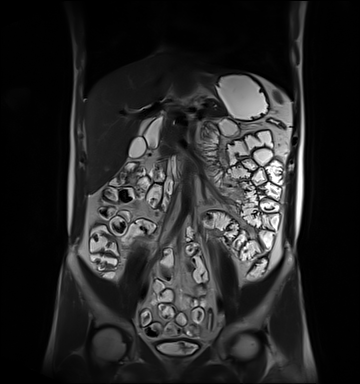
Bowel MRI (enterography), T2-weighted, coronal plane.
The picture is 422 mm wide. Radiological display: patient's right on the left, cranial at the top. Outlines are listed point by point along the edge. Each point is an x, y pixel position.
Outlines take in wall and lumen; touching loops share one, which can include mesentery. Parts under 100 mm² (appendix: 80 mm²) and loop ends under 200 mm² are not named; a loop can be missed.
This slice shows the stomach on the left side, the duodenum on both sides, the small intestine (jejunum and ileum) on both sides, the cecum on the right side, the ascending colon on the right side, the transverse colon on both sides, the descending colon on the left side and the sigmoid colon on the left side.
{"stomach": "outline (228, 73) (245, 73) (256, 78) (261, 83) (267, 94) (270, 106) (264, 116) (253, 121) (243, 122) (228, 115) (224, 106) (213, 92) (213, 85) (217, 79) (221, 75)", "duodenum": "outline (159, 114) (163, 115) (159, 143) (156, 148) (150, 149) (143, 137) (143, 133) (149, 123); outline (173, 154) (181, 157) (181, 164) (176, 169) (169, 171) (166, 167) (166, 159); outline (205, 121) (210, 121) (214, 124) (208, 141) (203, 141) (200, 138) (200, 129)", "small intestine (jejunum and ileum)": "outline (159, 160) (167, 171) (174, 176) (174, 188) (168, 209) (166, 211) (153, 209) (144, 199) (117, 204) (119, 209) (125, 209) (130, 213) (132, 221) (143, 217) (156, 224) (156, 230) (151, 235) (137, 237) (128, 245) (124, 245) (114, 235) (107, 222) (102, 219) (98, 212) (101, 193) (121, 170) (131, 172) (139, 164) (148, 169); outline (188, 226) (192, 227) (194, 231) (194, 238) (199, 244) (204, 263) (209, 273) (209, 279) (206, 284) (205, 316) (199, 325) (199, 334) (193, 337) (183, 332) (174, 335) (170, 332) (163, 331) (157, 336) (149, 336) (139, 323) (139, 313) (141, 310) (147, 308) (151, 312) (152, 319) (163, 325) (168, 321) (159, 315) (152, 290) (154, 278) (161, 275) (159, 261) (166, 247) (170, 247) (174, 255) (173, 266) (169, 269) (171, 279) (165, 283) (168, 288) (174, 291) (174, 303) (178, 304) (179, 297) (183, 294) (195, 295) (196, 283) (188, 267) (190, 258) (184, 251) (186, 244) (185, 229), minus the area inside outline (186, 309) (189, 309) (189, 310) (190, 311) (190, 319) (191, 320) (191, 323) (189, 323) (189, 319) (188, 318) (186, 313) (184, 311) (184, 310) (185, 310); outline (222, 118) (229, 118) (239, 126) (239, 132) (234, 136) (223, 136) (221, 134) (219, 136) (218, 155) (224, 168) (234, 165) (241, 158) (247, 157) (255, 150) (261, 148) (272, 150) (273, 154) (283, 164) (283, 186) (279, 211) (280, 223) (275, 232) (274, 243) (270, 251) (259, 256) (252, 262) (242, 262) (234, 256) (218, 240) (220, 232) (216, 229) (207, 229) (202, 224) (205, 212) (217, 209) (227, 212) (242, 228) (253, 231) (253, 228) (247, 224) (237, 210) (232, 206) (233, 199) (240, 195) (241, 190) (235, 186) (217, 187) (208, 176) (210, 164) (203, 154) (204, 142) (211, 139) (212, 131) (217, 121)", "cecum": "outline (88, 249) (98, 249) (107, 255) (109, 262) (118, 262) (115, 270) (115, 276) (112, 279) (107, 279) (100, 275) (89, 258)", "ascending colon": "outline (97, 220) (105, 223) (113, 234) (118, 245) (118, 261) (109, 261) (108, 255) (98, 248) (88, 248) (89, 228)", "transverse colon": "outline (130, 161) (137, 161) (138, 164) (133, 170) (127, 171) (124, 167) (126, 163); outline (260, 129) (269, 129) (272, 132) (273, 149) (268, 147) (257, 148) (251, 154) (241, 157) (234, 164) (230, 164) (225, 151) (226, 144) (233, 139) (241, 137) (247, 132); outline (269, 117) (280, 120) (285, 124) (286, 128) (279, 128) (266, 122) (266, 119)", "descending colon": "outline (268, 252) (269, 252) (268, 265) (263, 274) (253, 280) (248, 280) (246, 278) (248, 270) (259, 257)", "sigmoid colon": "outline (209, 307) (213, 312) (213, 323) (210, 330) (206, 327) (206, 314)"}